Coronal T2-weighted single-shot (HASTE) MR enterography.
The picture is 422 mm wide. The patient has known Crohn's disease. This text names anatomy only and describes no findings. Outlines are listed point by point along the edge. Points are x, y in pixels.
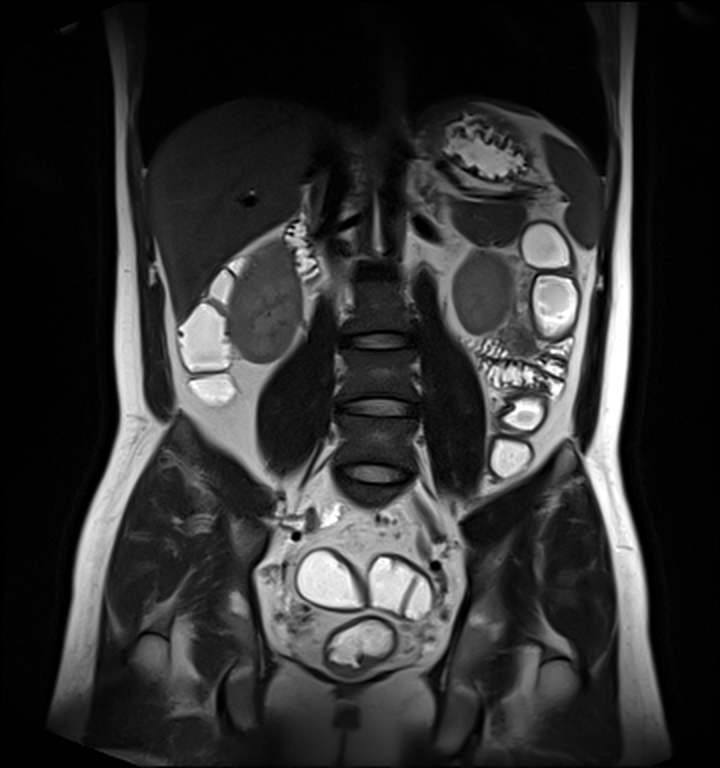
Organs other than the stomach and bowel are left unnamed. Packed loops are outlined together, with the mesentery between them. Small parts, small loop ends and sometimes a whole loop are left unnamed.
The slice passes through the stomach on the patient's left, the duodenum on the patient's right, the small intestine (jejunum and ileum) on the patient's left, the ascending colon on the patient's right, the descending colon on the patient's left, the sigmoid colon on both sides of the midline and the rectum.
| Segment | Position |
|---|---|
| stomach | outline 464,108 487,110 511,124 531,158 529,169 511,179 484,181 444,157 438,147 440,130 |
| duodenum | outline 300,208 307,210 311,237 321,264 321,279 313,291 306,289 296,277 290,254 282,243 286,222 |
| small intestine (jejunum and ileum) | outline 516,320 529,324 544,342 573,338 565,389 557,399 548,399 531,389 514,391 502,399 480,373 468,347 470,340 493,334 |
| ascending colon | outline 238,256 245,258 245,265 225,308 227,335 235,352 231,375 237,393 223,407 208,407 188,389 186,372 176,351 176,326 202,299 212,278 |
| descending colon | outline 520,390 541,394 547,400 547,417 527,438 533,448 531,463 509,479 496,479 488,471 490,440 498,433 494,416 504,400; outline 538,218 557,224 569,240 581,292 577,325 571,335 557,341 544,341 532,329 528,292 534,270 524,263 518,251 524,226 |
| sigmoid colon | outline 322,546 337,550 362,576 378,554 405,556 431,578 435,592 431,613 421,621 406,621 377,609 338,613 304,601 294,589 294,572 306,552 |
| rectum | outline 360,616 379,616 393,624 399,638 397,649 389,659 357,677 340,677 324,665 322,646 334,628 |